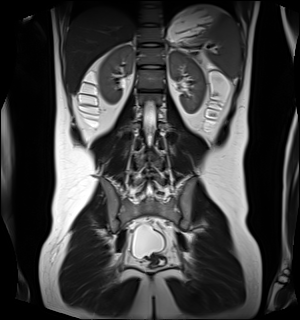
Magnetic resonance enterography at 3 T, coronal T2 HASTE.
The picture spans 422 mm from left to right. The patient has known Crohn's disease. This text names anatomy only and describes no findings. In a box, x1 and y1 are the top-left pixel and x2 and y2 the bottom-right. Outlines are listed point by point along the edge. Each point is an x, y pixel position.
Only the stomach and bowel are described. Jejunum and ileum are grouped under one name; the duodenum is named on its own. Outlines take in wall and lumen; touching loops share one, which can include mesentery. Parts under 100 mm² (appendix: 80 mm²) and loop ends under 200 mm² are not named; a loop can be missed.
This slice shows the stomach on the left side, the ascending colon on the right side, the descending colon on the left side and the rectum.
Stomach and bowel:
- Stomach: box x1=165 y1=6 x2=213 y2=44
- Ascending colon: box x1=77 y1=70 x2=100 y2=128
- Descending colon: outline 209,64 216,66 226,76 231,82 231,90 215,124 209,131 205,131 203,124 204,111 209,100 209,83 207,74 207,66
- Rectum: box x1=130 y1=222 x2=167 y2=268